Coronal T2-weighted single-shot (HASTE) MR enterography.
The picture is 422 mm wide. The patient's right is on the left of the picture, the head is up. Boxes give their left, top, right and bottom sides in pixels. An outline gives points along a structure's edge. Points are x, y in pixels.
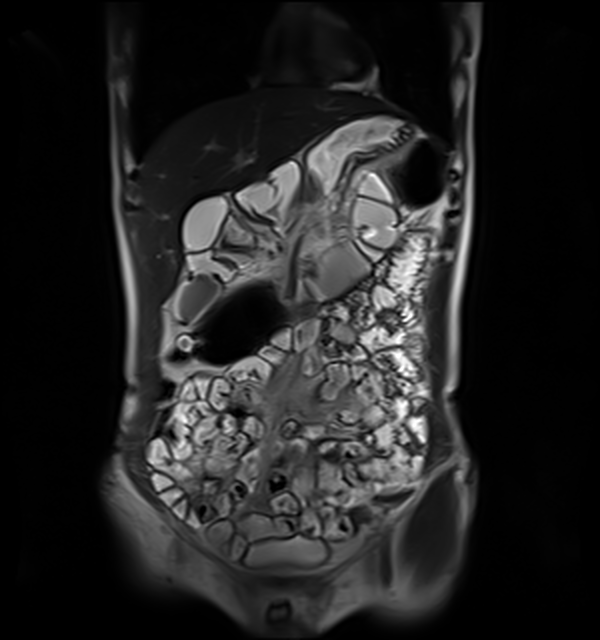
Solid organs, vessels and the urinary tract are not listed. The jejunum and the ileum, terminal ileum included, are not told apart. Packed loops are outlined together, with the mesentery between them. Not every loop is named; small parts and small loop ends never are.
This slice shows the stomach on both sides of the midline, the small intestine (jejunum and ileum) on both sides of the midline, the transverse colon on both sides of the midline and the sigmoid colon on the patient's left.
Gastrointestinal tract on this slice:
- Stomach: outline (380, 110) (401, 114) (413, 122) (417, 133) (411, 143) (373, 165) (358, 169) (331, 195) (317, 201) (302, 201) (293, 212) (293, 225) (285, 237) (274, 235) (261, 223) (246, 221) (234, 207) (230, 194) (242, 184) (257, 178) (280, 160) (301, 160) (308, 146) (338, 124)
- Small intestine (jejunum and ileum): outline (412, 212) (423, 212) (423, 225) (431, 232) (431, 249) (423, 268) (425, 289) (419, 306) (419, 329) (423, 340) (421, 373) (423, 385) (427, 388) (429, 418) (423, 463) (401, 487) (384, 485) (372, 491) (369, 485) (364, 485) (357, 490) (355, 505) (347, 512) (357, 528) (351, 539) (339, 543) (303, 535) (266, 539) (252, 543) (239, 559) (226, 557) (208, 541) (203, 531) (190, 529) (178, 521) (154, 497) (148, 485) (144, 448) (156, 429) (158, 410) (176, 399) (180, 384) (190, 374) (200, 370) (216, 376) (221, 374) (228, 366) (255, 354) (278, 330) (299, 322) (302, 310) (335, 300) (354, 286) (371, 280) (376, 264) (404, 243) (406, 220), excluding the area inside outline (290, 354) (299, 356) (304, 376) (319, 376) (315, 397) (320, 402) (341, 402) (341, 405) (325, 423) (302, 423) (288, 417) (279, 424) (277, 431) (287, 444) (287, 457) (297, 460) (304, 454) (315, 456) (313, 473) (304, 485) (297, 475) (286, 475) (282, 464) (276, 461) (265, 478) (265, 503) (257, 507) (246, 507) (234, 517) (238, 508) (245, 506) (258, 493) (262, 473) (260, 442) (266, 433) (266, 424) (257, 413) (250, 411) (252, 388) (265, 386) (272, 379) (276, 368), outline (194, 466) (199, 466) (203, 470) (203, 475) (195, 484) (195, 487) (188, 491) (182, 485) (182, 482) (187, 482) (194, 477), outline (324, 470) (329, 470) (331, 472) (331, 477) (333, 478) (333, 483) (331, 485) (328, 485) (322, 477) (324, 475) and outline (224, 472) (229, 472) (231, 474) (231, 477) (227, 481) (222, 477) (222, 474)
- Transverse colon: outline (418, 140) (433, 142) (445, 154) (443, 195) (433, 205) (414, 209) (399, 222) (399, 239) (373, 266) (371, 279) (354, 285) (335, 299) (298, 311) (287, 325) (270, 333) (255, 351) (233, 363) (214, 367) (195, 359) (186, 361) (174, 349) (176, 336) (190, 328) (174, 325) (164, 309) (164, 302) (174, 289) (184, 256) (207, 250) (222, 231) (228, 214) (242, 228) (255, 230) (257, 245) (251, 251) (233, 256) (237, 269) (221, 284) (223, 293) (258, 278) (273, 282) (283, 292) (298, 270) (317, 260) (322, 252) (341, 248) (352, 239) (350, 204) (358, 176) (383, 174) (388, 168) (409, 160)
- Sigmoid colon: outline (408, 490) (413, 490) (413, 495) (395, 509) (382, 507) (374, 501) (378, 494) (395, 494)